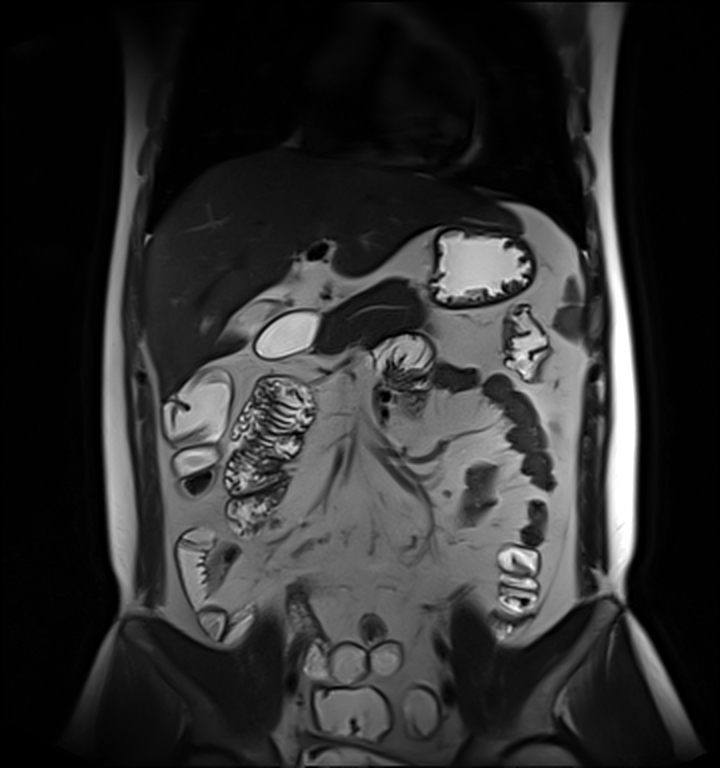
Coronal T2-weighted MRI of the abdomen and pelvis (MR enterography).
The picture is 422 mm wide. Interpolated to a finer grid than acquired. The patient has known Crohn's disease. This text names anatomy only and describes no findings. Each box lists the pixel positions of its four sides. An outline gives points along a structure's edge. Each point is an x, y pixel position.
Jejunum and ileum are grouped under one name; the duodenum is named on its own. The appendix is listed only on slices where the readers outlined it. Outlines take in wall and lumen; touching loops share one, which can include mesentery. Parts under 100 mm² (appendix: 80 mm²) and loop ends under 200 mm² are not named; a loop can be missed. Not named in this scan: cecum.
This slice shows the stomach on both sides of the midline, the duodenum, the small intestine on both sides of the midline, the ascending colon on the patient's right, the descending colon on the patient's left and the sigmoid colon.
Stomach, 2 separate parts: box left=252, top=308, right=321, bottom=361; box left=426, top=224, right=537, bottom=309.
The duodenum lies at box left=374, top=332, right=435, bottom=377.
The small intestine appears in 6 parts: outline (194, 526) (213, 528) (218, 546) (237, 544) (241, 550) (227, 577) (209, 598) (228, 612) (246, 604) (255, 606) (251, 629) (233, 647) (216, 645) (204, 635) (178, 579) (172, 548) (178, 536); box left=222, top=374, right=317, bottom=537; outline (294, 580) (305, 580) (309, 605) (334, 644) (342, 640) (359, 642) (360, 616) (373, 612) (385, 622) (387, 637) (401, 642) (405, 650) (403, 665) (389, 677) (370, 675) (361, 682) (363, 685) (328, 685) (308, 679) (300, 669) (304, 640) (298, 637) (286, 613) (286, 588); outline (434, 360) (449, 362) (458, 368) (475, 368) (482, 380) (492, 374) (505, 374) (531, 400) (547, 434) (547, 449) (553, 460) (557, 487) (551, 493) (540, 491) (520, 473) (520, 456) (508, 449) (504, 441) (506, 422) (479, 387) (461, 393) (432, 387) (423, 407) (417, 413) (410, 413) (412, 398) (407, 393) (392, 395) (380, 385) (380, 374) (384, 373) (386, 366) (400, 376) (417, 378) (428, 371); box left=460, top=462, right=497, bottom=525; box left=496, top=498, right=549, bottom=611.
The ascending colon lies at box left=160, top=366, right=233, bottom=497.
Descending colon, 2 separate parts: outline (494, 604) (499, 604) (503, 613) (508, 616) (516, 612) (527, 612) (532, 606) (539, 608) (539, 615) (533, 618) (533, 623) (525, 627) (502, 627) (490, 621) (488, 617) (488, 608); box left=502, top=302, right=551, bottom=383.
Sigmoid colon, 2 separate parts: box left=310, top=684, right=393, bottom=743; box left=404, top=686, right=441, bottom=739.